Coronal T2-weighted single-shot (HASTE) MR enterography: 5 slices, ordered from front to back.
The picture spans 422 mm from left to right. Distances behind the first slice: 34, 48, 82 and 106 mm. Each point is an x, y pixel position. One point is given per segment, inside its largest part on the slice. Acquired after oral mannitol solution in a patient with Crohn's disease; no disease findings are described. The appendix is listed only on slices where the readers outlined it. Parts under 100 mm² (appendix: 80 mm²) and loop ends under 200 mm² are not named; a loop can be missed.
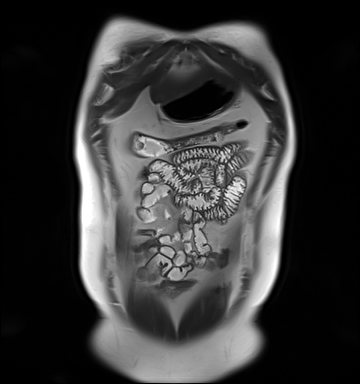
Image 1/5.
Stomach (213, 96), small intestine (jejunum and ileum) (239, 188), transverse colon (141, 145).
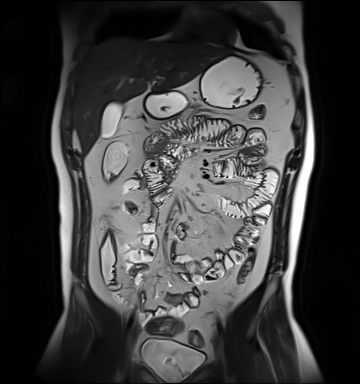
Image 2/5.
Stomach (231, 82), small intestine (jejunum and ileum) (266, 210), ascending colon (111, 171), transverse colon (117, 151), descending colon (247, 267), sigmoid colon (166, 326).
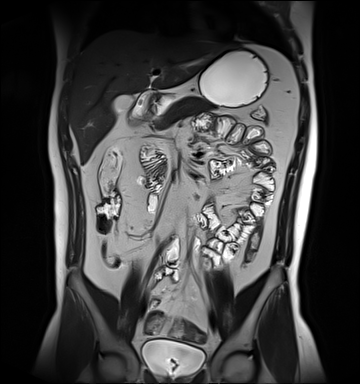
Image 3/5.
Stomach (237, 78), duodenum (138, 114), small intestine (jejunum and ileum) (225, 255), appendix (117, 261), cecum (104, 221), ascending colon (111, 201), transverse colon (112, 159), descending colon (254, 240), sigmoid colon (182, 328).
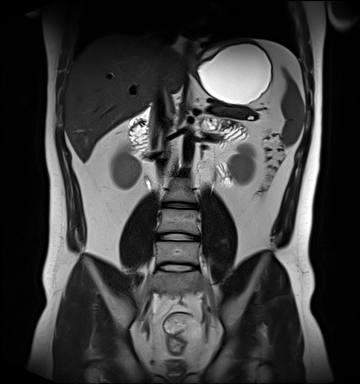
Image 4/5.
Stomach (240, 73), duodenum (138, 135), small intestine (jejunum and ileum) (230, 133), descending colon (275, 155), sigmoid colon (178, 321), rectum (176, 367).
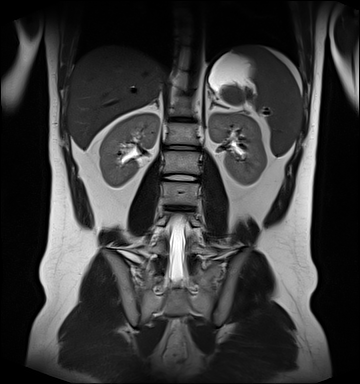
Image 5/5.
Stomach (229, 68), rectum (175, 356).
In order along the tract: stomach (images 1, 2, 3, 4 and 5); duodenum (images 3 and 4); small intestine (jejunum and ileum) (images 1, 2, 3 and 4); appendix (image 3); cecum (image 3); ascending colon (images 2 and 3); transverse colon (images 1, 2 and 3); descending colon (images 2, 3 and 4); sigmoid colon (images 2, 3 and 4); rectum (images 4 and 5).